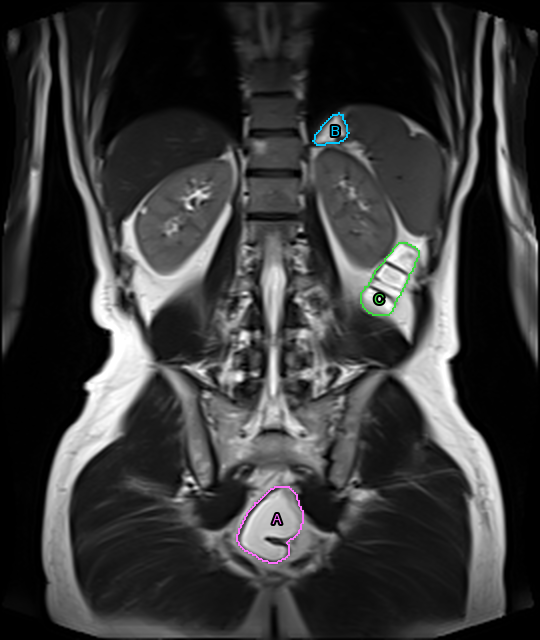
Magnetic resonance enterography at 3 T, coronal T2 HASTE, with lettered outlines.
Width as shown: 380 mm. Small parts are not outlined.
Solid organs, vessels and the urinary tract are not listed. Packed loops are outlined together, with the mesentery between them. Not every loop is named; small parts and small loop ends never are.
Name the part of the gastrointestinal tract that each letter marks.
A: rectum
B: stomach
C: descending colon